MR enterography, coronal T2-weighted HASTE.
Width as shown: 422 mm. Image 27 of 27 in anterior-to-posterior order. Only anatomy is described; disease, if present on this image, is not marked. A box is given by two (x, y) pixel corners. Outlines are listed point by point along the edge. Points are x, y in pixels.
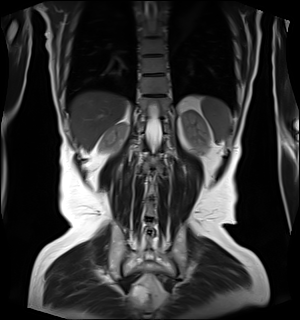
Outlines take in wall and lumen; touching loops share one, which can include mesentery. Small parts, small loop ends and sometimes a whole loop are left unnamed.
The slice passes through the rectum.
The rectum lies at box (131, 279)-(155, 305).